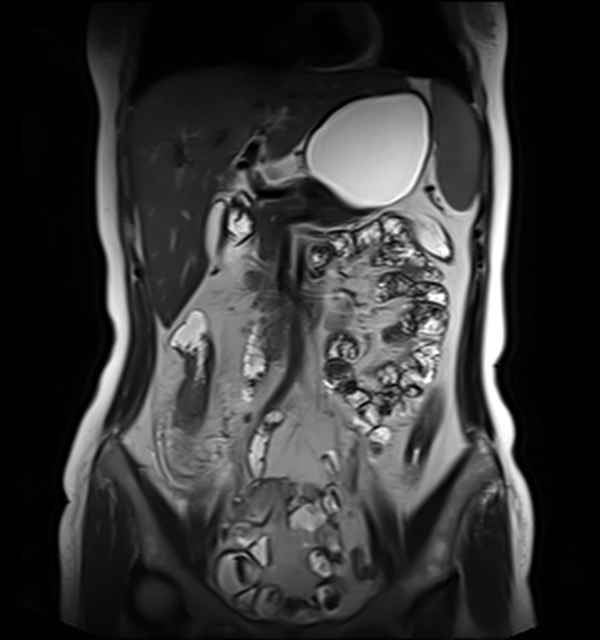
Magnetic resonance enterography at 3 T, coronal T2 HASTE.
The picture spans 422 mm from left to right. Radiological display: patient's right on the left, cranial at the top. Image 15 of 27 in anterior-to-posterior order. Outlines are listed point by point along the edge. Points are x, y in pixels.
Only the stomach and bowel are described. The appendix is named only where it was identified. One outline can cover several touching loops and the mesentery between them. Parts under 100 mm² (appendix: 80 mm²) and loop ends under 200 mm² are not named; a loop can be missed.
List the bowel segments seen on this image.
Seen on this image: the stomach on both sides of the midline, the duodenum, the small intestine (jejunum and ileum) on both sides of the midline, the ascending colon to the right of the midline, the transverse colon on both sides of the midline, the descending colon to the left of the midline and the sigmoid colon to the left of the midline.
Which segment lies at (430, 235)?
Transverse colon.
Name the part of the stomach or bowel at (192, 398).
Ascending colon.
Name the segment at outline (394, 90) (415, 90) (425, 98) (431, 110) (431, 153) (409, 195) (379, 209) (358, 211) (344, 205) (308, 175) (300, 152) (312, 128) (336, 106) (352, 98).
Stomach.
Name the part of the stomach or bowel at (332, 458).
Small intestine (jejunum and ileum).
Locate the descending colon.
Outline (436, 388) (443, 394) (445, 415) (437, 430) (437, 439) (431, 453) (423, 458) (419, 467) (412, 467) (404, 461) (404, 446) (420, 406) (426, 401) (426, 396).